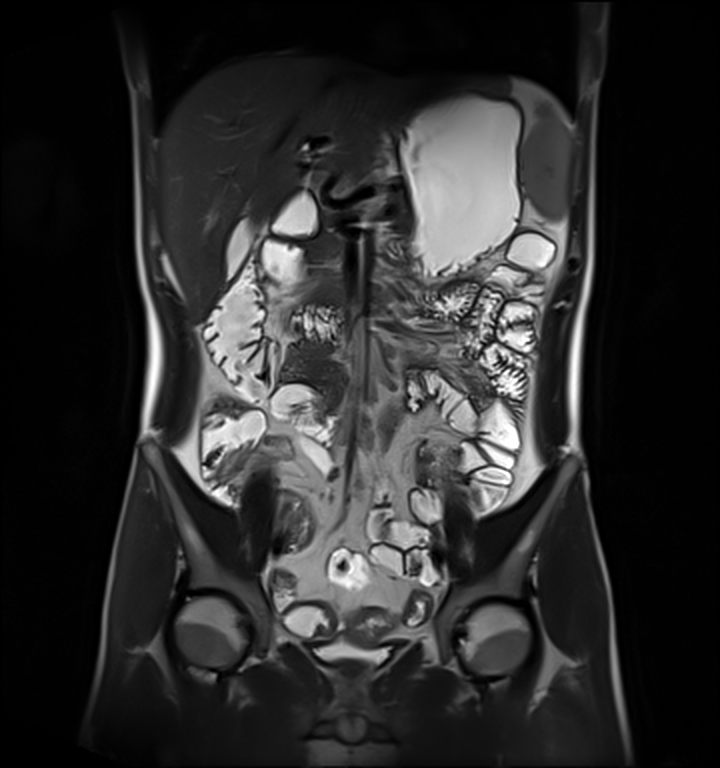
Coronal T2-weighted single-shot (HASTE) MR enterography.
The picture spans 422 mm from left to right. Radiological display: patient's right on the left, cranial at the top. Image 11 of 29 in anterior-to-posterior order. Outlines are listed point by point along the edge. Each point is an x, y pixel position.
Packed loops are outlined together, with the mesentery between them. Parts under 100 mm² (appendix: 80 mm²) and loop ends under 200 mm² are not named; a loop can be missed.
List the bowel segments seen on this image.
This slice shows the stomach on both sides of the midline, the duodenum, the small intestine (jejunum and ileum) on both sides of the midline, the cecum on the patient's right, the ascending colon on the patient's right, the transverse colon on both sides of the midline and the sigmoid colon on the patient's left.
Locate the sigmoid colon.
Outline 416,480 424,490 439,486 441,509 433,527 426,527 421,519 414,519 408,513 404,492; outline 480,466 507,468 509,493 499,507 483,515 472,515 466,509 466,478.
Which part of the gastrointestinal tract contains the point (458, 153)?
Stomach.
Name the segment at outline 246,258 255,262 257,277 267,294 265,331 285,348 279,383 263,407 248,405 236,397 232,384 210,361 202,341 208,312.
Transverse colon.
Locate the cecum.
Outline 218,452 247,452 243,469 231,480 239,488 239,501 235,507 214,499 198,475 200,460 207,460.
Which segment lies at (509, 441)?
Small intestine (jejunum and ileum).